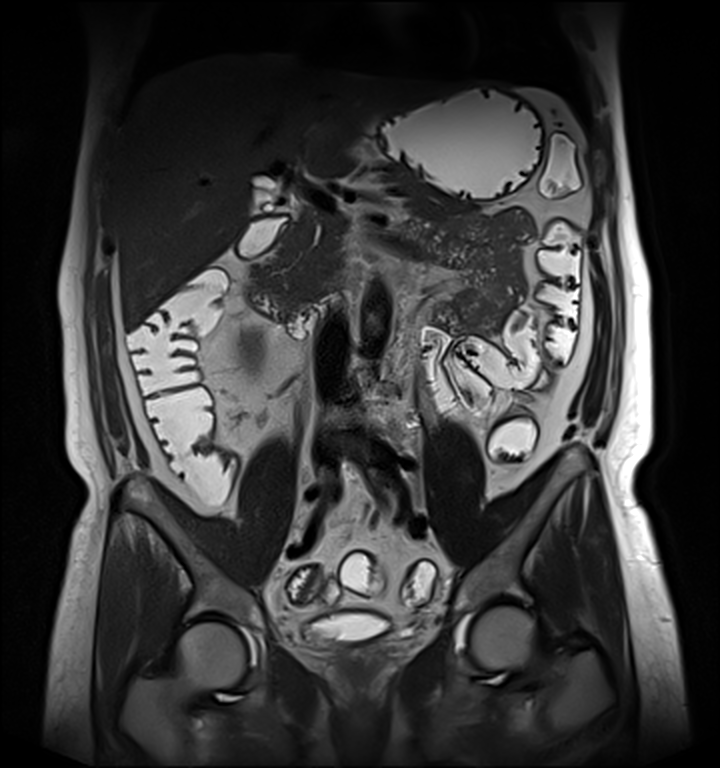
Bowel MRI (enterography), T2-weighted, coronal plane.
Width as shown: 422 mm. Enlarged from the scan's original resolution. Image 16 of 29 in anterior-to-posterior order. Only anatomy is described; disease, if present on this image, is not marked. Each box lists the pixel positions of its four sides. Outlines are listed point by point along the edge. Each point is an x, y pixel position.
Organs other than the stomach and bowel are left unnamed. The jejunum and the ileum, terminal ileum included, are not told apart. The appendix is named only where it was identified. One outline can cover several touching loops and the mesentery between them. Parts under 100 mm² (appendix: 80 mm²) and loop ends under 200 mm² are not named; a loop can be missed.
{"stomach": "box left=374, top=84, right=545, bottom=205", "duodenum": "box left=234, top=212, right=291, bottom=261; outline (254, 278) (270, 292) (275, 290) (284, 302) (298, 308) (334, 288) (341, 288) (343, 299) (325, 312) (311, 339) (294, 341) (277, 321) (268, 321) (244, 301) (244, 282) (251, 282)", "small intestine (jejunum and ileum)": "box left=398, top=204, right=543, bottom=423", "cecum": "box left=166, top=444, right=241, bottom=509", "ascending colon": "box left=124, top=310, right=215, bottom=459", "transverse colon": "outline (210, 264) (229, 270) (231, 283) (223, 296) (223, 315) (211, 335) (200, 341) (198, 330) (187, 315) (164, 317) (154, 312) (158, 302) (175, 292) (194, 272); box left=536, top=130, right=583, bottom=201", "descending colon": "outline (544, 364) (547, 364) (549, 369) (557, 374) (557, 379) (549, 391) (534, 393) (528, 389) (528, 386) (540, 375) (540, 372) (544, 369); box left=532, top=216, right=587, bottom=369", "sigmoid colon": "box left=282, top=548, right=387, bottom=609; box left=398, top=556, right=441, bottom=613; box left=484, top=404, right=539, bottom=467"}